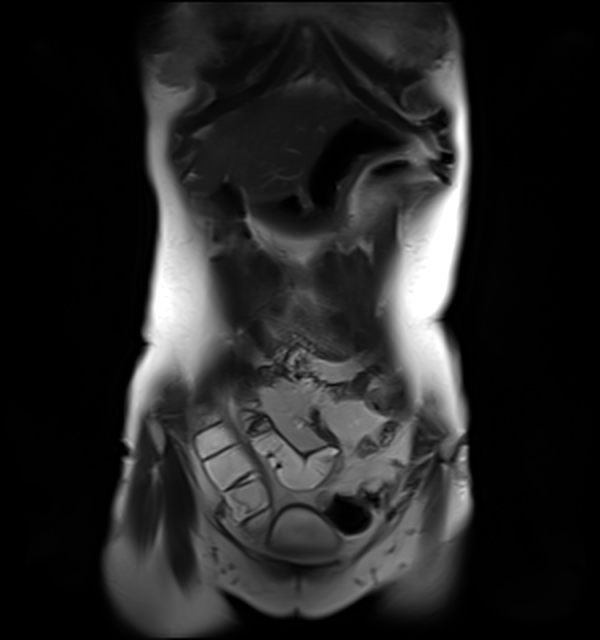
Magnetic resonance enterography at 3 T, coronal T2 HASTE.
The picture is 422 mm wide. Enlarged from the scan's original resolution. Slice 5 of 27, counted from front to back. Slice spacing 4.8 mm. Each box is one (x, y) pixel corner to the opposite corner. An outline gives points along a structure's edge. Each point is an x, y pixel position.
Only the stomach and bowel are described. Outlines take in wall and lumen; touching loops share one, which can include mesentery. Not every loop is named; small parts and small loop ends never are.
Seen on this image: the stomach, the small intestine on both sides of the midline, the cecum to the right of the midline, the transverse colon to the left of the midline, the descending colon to the left of the midline and the sigmoid colon.
The stomach lies at outline 354,116 369,116 403,132 411,141 405,149 380,155 365,164 345,194 345,215 335,227 296,237 258,221 250,213 252,202 275,200 286,194 303,194 306,174 324,142 342,122.
Small intestine, 2 separate parts: outline 298,312 310,316 325,316 337,326 347,344 347,359 317,360 319,375 328,382 345,382 358,372 375,370 381,389 393,396 395,411 382,415 368,409 361,399 346,399 337,403 327,399 320,401 317,393 287,379 278,379 273,385 260,387 257,390 261,402 259,409 273,420 275,427 300,452 315,450 326,443 309,427 296,427 296,420 307,418 310,408 317,406 321,419 339,440 343,465 335,475 311,491 290,491 278,483 274,472 262,461 265,479 271,490 271,505 263,513 241,525 222,523 222,494 206,477 200,460 207,460 220,452 231,450 238,443 238,432 232,424 237,428 241,439 246,439 236,417 238,406 234,401 234,394 254,368 270,363 266,354 276,341 280,328 291,326; outline 388,420 395,420 399,424 393,441 367,457 356,455 356,444 364,436 375,434.
Cecum: outline 220,416 227,418 235,428 237,443 231,449 220,451 207,459 200,459 192,443 194,434 206,422.
The transverse colon lies at box (370, 160) to (411, 181).
The descending colon occupies outline 396,474 399,474 399,483 393,497 387,507 376,509 362,493 364,482 381,484 391,480.
The sigmoid colon occupies outline 362,484 363,497 379,511 373,514 371,525 363,533 344,535 324,517 318,500 334,492 355,494.